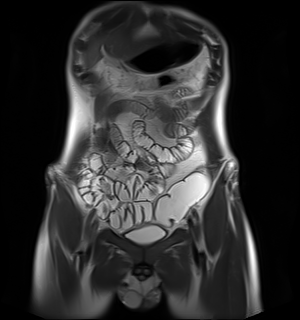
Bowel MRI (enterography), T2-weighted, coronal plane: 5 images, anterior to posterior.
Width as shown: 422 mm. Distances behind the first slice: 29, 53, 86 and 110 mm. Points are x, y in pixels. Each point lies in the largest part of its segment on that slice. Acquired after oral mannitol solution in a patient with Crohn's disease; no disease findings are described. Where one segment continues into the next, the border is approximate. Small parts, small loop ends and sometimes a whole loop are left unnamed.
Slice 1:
Stomach (165, 57), small bowel (189, 144), transverse colon (163, 80), descending colon (200, 180), sigmoid colon (175, 200).
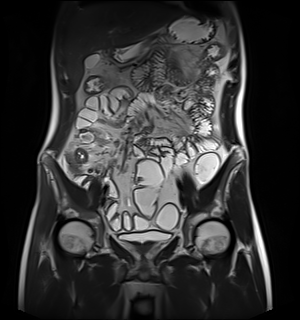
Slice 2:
Stomach (187, 29), small bowel (86, 123), cecum (72, 166), ascending colon (93, 85), transverse colon (215, 51), descending colon (206, 165), sigmoid colon (149, 176).
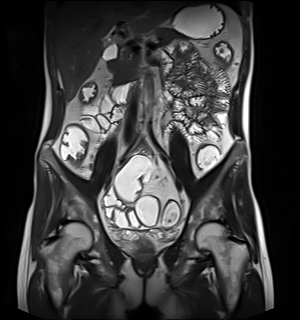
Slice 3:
Stomach (203, 21), duodenum (120, 94), small bowel (221, 117), cecum (77, 163), ascending colon (75, 140), transverse colon (222, 50), descending colon (207, 154), sigmoid colon (136, 171), rectum (145, 254).
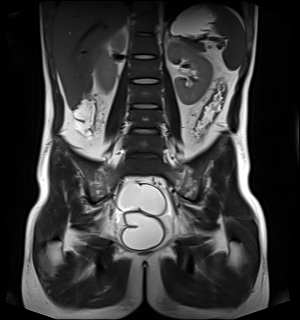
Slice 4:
Stomach (194, 21), small bowel (117, 215), ascending colon (85, 113), descending colon (211, 109), sigmoid colon (127, 199), rectum (144, 230).
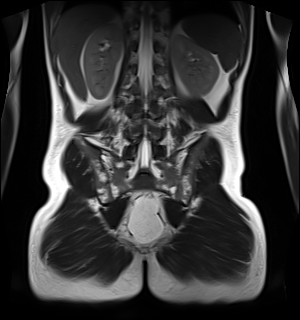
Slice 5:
Rectum (144, 222).
Course from stomach to rectum: stomach (slices 1, 2, 3 and 4); duodenum (slice 3); small bowel (slices 1, 2, 3 and 4); cecum (slices 2 and 3); ascending colon (slices 2, 3 and 4); transverse colon (slices 1, 2 and 3); descending colon (slices 1, 2, 3 and 4); sigmoid colon (slices 1, 2, 3 and 4); rectum (slices 3, 4 and 5).